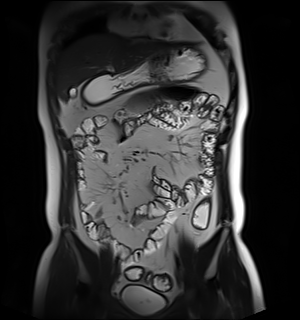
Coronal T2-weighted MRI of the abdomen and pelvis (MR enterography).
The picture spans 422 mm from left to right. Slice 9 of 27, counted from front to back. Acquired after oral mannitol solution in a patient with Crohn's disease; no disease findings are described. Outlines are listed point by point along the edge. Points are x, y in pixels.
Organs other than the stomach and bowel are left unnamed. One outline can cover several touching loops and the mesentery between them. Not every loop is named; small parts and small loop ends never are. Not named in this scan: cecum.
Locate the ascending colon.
Outline 112,116 124,127 125,139 121,143 118,143 115,140 117,129 110,121 110,118.
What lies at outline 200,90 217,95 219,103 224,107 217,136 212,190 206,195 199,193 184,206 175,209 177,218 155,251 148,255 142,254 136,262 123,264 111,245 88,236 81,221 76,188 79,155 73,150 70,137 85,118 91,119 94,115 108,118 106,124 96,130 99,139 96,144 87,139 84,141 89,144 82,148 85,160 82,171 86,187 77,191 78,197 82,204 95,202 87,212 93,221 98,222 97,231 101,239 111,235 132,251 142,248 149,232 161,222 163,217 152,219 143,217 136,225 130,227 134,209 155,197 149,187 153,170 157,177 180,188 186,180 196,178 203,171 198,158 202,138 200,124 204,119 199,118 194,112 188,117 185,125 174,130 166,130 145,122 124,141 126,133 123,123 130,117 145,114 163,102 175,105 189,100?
Jejunum/ileum.
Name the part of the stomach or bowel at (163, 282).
Sigmoid colon.
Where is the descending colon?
Outline 207,195 211,197 211,212 209,214 193,214 191,212 193,208.
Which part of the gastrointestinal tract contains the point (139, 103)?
Transverse colon.
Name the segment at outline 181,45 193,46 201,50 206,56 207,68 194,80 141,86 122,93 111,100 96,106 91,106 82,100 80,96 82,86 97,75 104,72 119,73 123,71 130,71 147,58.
Stomach.
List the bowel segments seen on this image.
Seen on this image: the stomach on both sides of the midline, the jejunum/ileum on both sides of the midline, the ascending colon to the right of the midline, the transverse colon on both sides of the midline, the descending colon to the left of the midline and the sigmoid colon.